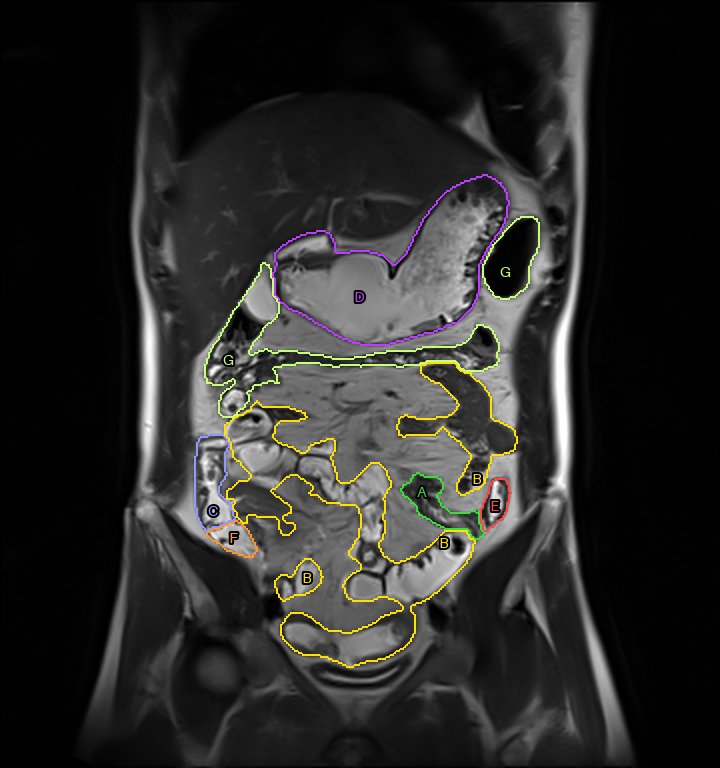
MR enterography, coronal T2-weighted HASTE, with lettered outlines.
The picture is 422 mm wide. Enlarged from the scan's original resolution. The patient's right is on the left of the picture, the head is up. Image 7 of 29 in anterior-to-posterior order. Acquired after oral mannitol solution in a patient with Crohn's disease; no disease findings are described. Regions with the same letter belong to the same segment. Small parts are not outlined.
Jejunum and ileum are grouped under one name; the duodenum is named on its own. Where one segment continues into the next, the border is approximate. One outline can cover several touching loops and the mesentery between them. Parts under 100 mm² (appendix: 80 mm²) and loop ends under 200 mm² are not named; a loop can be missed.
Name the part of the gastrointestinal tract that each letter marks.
A: sigmoid colon
B: small intestine (jejunum and ileum)
C: ascending colon
D: stomach
E: descending colon
F: cecum
G: transverse colon